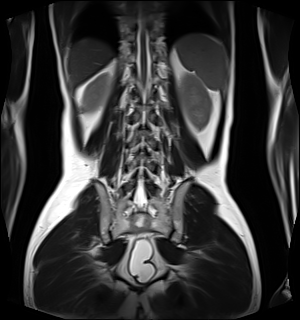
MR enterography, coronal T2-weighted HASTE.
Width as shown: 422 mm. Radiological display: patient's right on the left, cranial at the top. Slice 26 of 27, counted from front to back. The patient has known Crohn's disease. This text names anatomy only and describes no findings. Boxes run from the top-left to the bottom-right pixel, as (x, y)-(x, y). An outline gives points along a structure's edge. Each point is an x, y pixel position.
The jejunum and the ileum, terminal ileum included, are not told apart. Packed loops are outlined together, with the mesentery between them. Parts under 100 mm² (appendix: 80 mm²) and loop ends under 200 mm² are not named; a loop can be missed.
The slice passes through the rectum.
The rectum is seen at box (127, 237)-(157, 284).